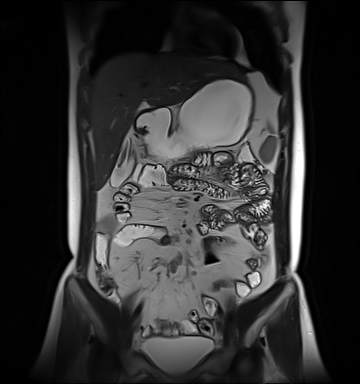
MR enterography, coronal T2-weighted HASTE.
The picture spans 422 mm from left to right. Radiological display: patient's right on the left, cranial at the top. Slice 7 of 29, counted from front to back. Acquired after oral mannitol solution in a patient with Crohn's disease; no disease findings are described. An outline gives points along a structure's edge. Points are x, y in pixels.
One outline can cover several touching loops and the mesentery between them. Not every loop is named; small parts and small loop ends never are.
This slice shows the stomach on both sides of the midline, the small intestine on both sides of the midline, the cecum to the right of the midline, the ascending colon to the right of the midline, the transverse colon on both sides of the midline, the descending colon to the left of the midline and the sigmoid colon to the left of the midline.
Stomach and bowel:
- Stomach: outline (216, 78) (241, 80) (252, 88) (255, 105) (251, 126) (245, 136) (234, 145) (199, 150) (179, 160) (165, 160) (149, 155) (141, 136) (133, 127) (136, 116) (144, 109) (167, 107) (172, 113) (172, 132) (177, 125) (177, 114) (181, 104) (201, 86)
- Small intestine: outline (114, 287) (118, 289) (118, 292) (120, 294) (121, 298) (121, 303) (115, 303) (104, 295) (105, 294) (110, 293) (111, 290); outline (126, 182) (132, 182) (136, 187) (141, 189) (138, 193) (131, 197) (129, 202) (131, 217) (127, 222) (164, 226) (169, 235) (177, 238) (176, 242) (164, 246) (157, 244) (150, 238) (140, 238) (127, 246) (120, 246) (112, 240) (114, 235) (124, 224) (115, 217) (112, 198) (114, 193); outline (192, 309) (195, 309) (200, 317) (210, 320) (214, 328) (212, 336) (204, 336) (199, 331) (197, 335) (192, 336) (152, 335) (144, 339) (139, 334) (141, 324) (150, 323) (155, 325) (155, 318) (166, 319) (168, 323) (180, 322) (187, 317) (189, 311); outline (208, 151) (229, 151) (233, 155) (233, 159) (238, 163) (254, 163) (263, 176) (263, 179) (268, 184) (272, 192) (272, 220) (269, 225) (263, 228) (268, 238) (261, 251) (258, 251) (241, 234) (238, 223) (229, 224) (222, 230) (211, 229) (205, 235) (201, 235) (196, 228) (196, 225) (202, 219) (199, 212) (202, 206) (214, 204) (221, 209) (232, 211) (244, 202) (242, 199) (237, 197) (233, 199) (216, 199) (196, 190) (177, 191) (168, 185) (169, 181) (166, 177) (167, 170) (165, 167) (168, 168) (176, 163) (190, 163) (191, 156), not counting the area inside outline (207, 174) (209, 174) (213, 177) (217, 178) (222, 183) (228, 185) (230, 187) (233, 187) (234, 189) (233, 190) (225, 190) (220, 186) (216, 185) (212, 182) (210, 182) (204, 179) (202, 176); outline (203, 294) (216, 301) (218, 305) (218, 314) (216, 317) (211, 317) (207, 313) (202, 302); outline (251, 271) (260, 272) (260, 281) (255, 287) (251, 289) (251, 292) (245, 297) (239, 297) (231, 286) (225, 286) (220, 290) (214, 291) (210, 287) (210, 285) (215, 281) (222, 279) (237, 279) (245, 281) (246, 274); outline (257, 256) (260, 257) (260, 265) (257, 268) (253, 269) (245, 263) (247, 259) (251, 257) (254, 257) (255, 259)
- Cecum: outline (98, 267) (101, 268) (102, 270) (100, 273) (102, 275) (113, 279) (116, 286) (109, 290) (99, 290) (97, 286) (97, 275) (95, 273)
- Ascending colon: outline (110, 215) (113, 215) (117, 220) (117, 226) (111, 237) (107, 269) (104, 271) (94, 261) (93, 244) (98, 223); outline (128, 137) (131, 139) (134, 150) (136, 158) (135, 165) (131, 175) (123, 182) (123, 185) (115, 188) (109, 183) (109, 176) (116, 161) (125, 148) (125, 140)
- Transverse colon: outline (137, 160) (143, 164) (161, 164) (166, 170) (165, 177) (168, 181) (167, 186) (142, 189) (136, 186) (130, 180) (124, 182) (132, 175); outline (245, 141) (246, 141) (245, 142) (245, 152) (244, 153) (244, 160) (245, 161) (242, 162) (238, 159) (237, 155) (239, 151) (240, 145)
- Descending colon: outline (247, 141) (249, 142) (249, 146) (255, 157) (268, 168) (268, 172) (272, 173) (273, 178) (270, 181) (264, 179) (264, 176) (254, 162) (248, 162) (245, 160)
- Sigmoid colon: outline (210, 236) (226, 236) (231, 238) (234, 242) (233, 244) (222, 241) (212, 244) (211, 249) (218, 258) (218, 260) (214, 263) (205, 262) (206, 251) (202, 245) (202, 239)